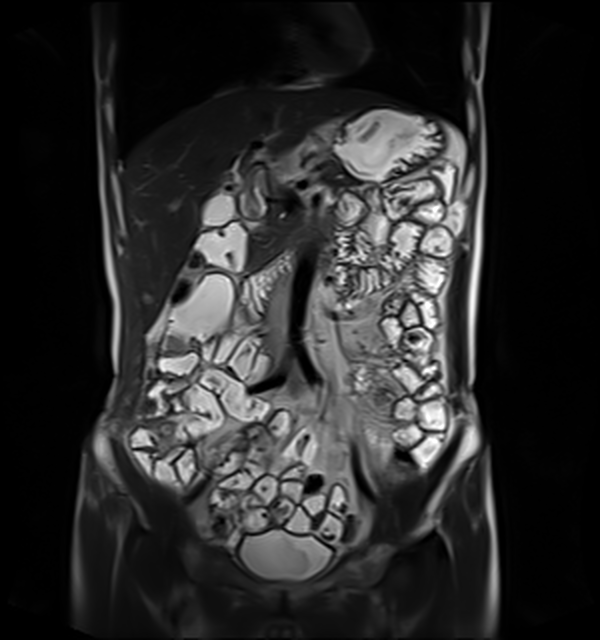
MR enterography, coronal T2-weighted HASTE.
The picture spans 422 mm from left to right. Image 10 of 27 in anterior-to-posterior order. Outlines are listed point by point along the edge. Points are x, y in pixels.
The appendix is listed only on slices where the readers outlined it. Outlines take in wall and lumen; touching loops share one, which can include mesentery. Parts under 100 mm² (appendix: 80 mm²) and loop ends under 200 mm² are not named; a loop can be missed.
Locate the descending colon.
Outline 448,160 457,164 455,203 451,207 444,203 446,182 428,173 432,166 443,166.
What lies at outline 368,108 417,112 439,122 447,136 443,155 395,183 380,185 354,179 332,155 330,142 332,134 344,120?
Stomach.
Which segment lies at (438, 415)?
Small intestine.
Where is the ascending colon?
Outline 162,332 181,338 199,354 199,365 185,389 171,395 157,389 144,391 146,384 142,379 144,372 153,370 156,365 158,338; outline 180,280 189,282 191,291 183,301 174,303 168,296 174,284; outline 192,254 201,256 201,259 203,260 201,267 188,269 186,260 188,259 188,256 191,256.
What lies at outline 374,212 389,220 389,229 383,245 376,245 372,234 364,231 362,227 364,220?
Transverse colon.
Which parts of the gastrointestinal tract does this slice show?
Seen on this image: the stomach to the left of the midline, the duodenum on both sides of the midline, the small intestine on both sides of the midline, the cecum to the right of the midline, the ascending colon to the right of the midline, the transverse colon on both sides of the midline, the descending colon to the left of the midline and the sigmoid colon.